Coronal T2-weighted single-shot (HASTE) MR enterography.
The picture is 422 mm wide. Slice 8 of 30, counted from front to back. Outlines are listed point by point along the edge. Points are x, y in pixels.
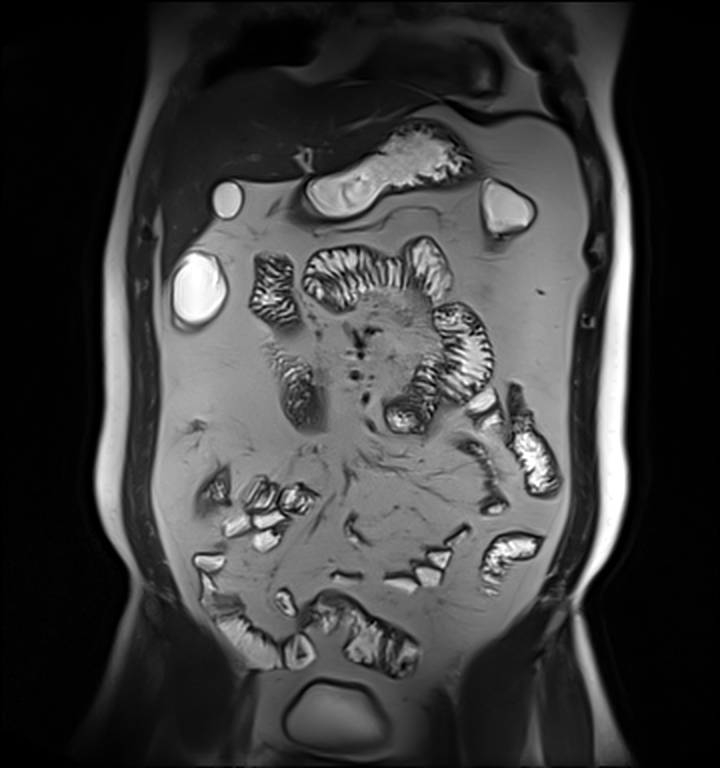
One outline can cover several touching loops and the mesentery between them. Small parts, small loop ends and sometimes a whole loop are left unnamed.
{"stomach": "outline 402,118 433,118 447,124 469,146 481,164 481,175 453,191 386,195 363,217 323,229 308,229 290,221 290,200 310,174 353,164", "small intestine (jejunum and ileum)": "outline 222,466 227,468 229,476 227,499 231,505 194,519 192,514 200,486; outline 258,476 280,486 303,482 319,497 303,515 291,516 281,543 267,553 256,551 249,535 228,539 227,563 215,576 215,585 220,592 237,594 251,623 276,640 297,632 298,624 306,636 313,636 317,659 303,671 252,671 244,667 198,603 200,582 192,554 213,550 216,542 228,539 220,531 222,518 240,511 242,490; outline 256,254 281,254 293,264 291,293 309,331 296,331 277,347 305,362 325,386 329,402 329,427 325,433 304,435 296,431 280,409 282,380 272,371 262,345 264,340 273,340 276,332 248,307; outline 282,586 291,590 299,606 295,617 284,615 274,603 274,592; outline 422,234 439,244 453,270 449,297 469,304 487,328 495,356 491,385 505,410 501,431 474,427 466,408 455,405 442,405 435,412 427,435 400,435 384,425 382,402 397,396 420,360 440,347 440,336 430,319 430,302 421,293 378,287 368,291 351,311 332,313 302,289 306,260 316,250 365,244 384,254 397,254 408,240; outline 462,524 469,524 471,531 469,535 455,538 453,557 441,585 433,589 422,587 409,595 384,585 384,574 407,570 410,560 421,558 426,546 441,544; outline 456,432 473,434 489,450 497,487 509,502 509,507 501,515 488,517 478,511 478,502 486,495 484,484 488,474 479,457 462,451 452,441", "ascending colon": "outline 194,248 223,258 229,278 229,303 213,325 180,335 172,327 168,286 180,258", "transverse colon": "outline 484,176 511,184 537,204 537,219 521,235 514,235 509,229 488,231 480,223 478,198", "descending colon": "outline 480,226 488,232 509,230 513,234 513,241 501,251 490,253 482,241; outline 524,530 541,532 545,536 541,549 531,559 510,561 490,545 490,540 498,532; outline 508,378 513,378 521,386 521,399 531,410 537,431 549,442 555,456 563,480 555,501 530,499 526,495 522,487 524,470 506,447 510,428 506,411 508,392 504,389 504,382", "sigmoid colon": "outline 322,588 343,590 374,616 413,634 421,644 417,671 403,679 388,679 344,659 345,631 306,635 296,621 298,608; outline 488,544 513,562 495,595 484,595 480,591 478,577 482,552"}